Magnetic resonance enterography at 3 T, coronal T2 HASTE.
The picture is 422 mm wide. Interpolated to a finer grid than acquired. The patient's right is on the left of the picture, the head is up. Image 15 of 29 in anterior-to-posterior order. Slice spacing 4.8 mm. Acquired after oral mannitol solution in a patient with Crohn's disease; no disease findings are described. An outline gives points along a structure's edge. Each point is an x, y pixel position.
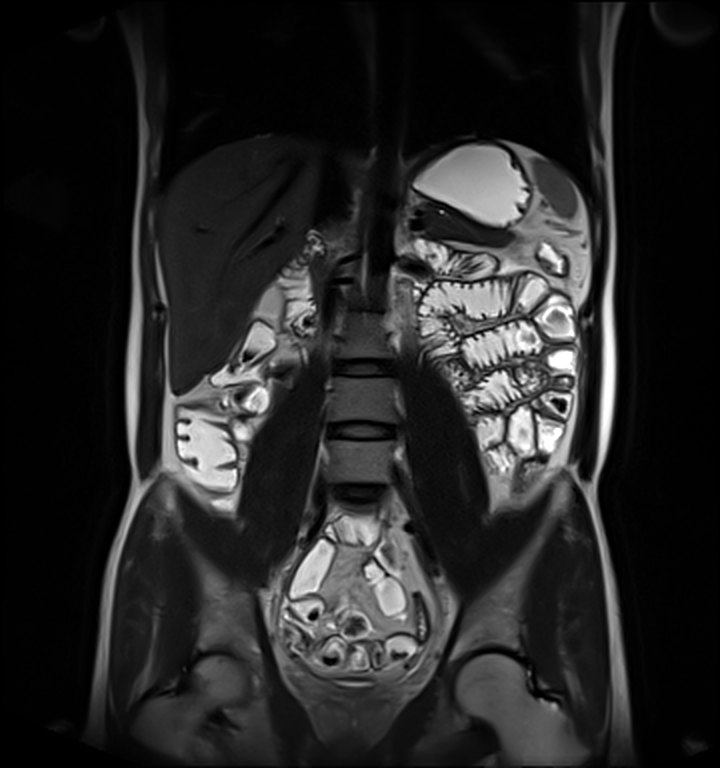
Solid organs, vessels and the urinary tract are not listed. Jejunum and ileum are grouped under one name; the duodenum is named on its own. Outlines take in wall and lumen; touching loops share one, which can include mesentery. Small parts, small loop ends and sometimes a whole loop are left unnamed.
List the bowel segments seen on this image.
The slice passes through the stomach on the left side, the duodenum on both sides, the jejunum/ileum on both sides, the ascending colon on the right side, the transverse colon on the left side, the descending colon on the left side and the sigmoid colon on the left side.
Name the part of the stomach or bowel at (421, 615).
Sigmoid colon.
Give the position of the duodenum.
Outline 308,230 315,230 323,238 325,253 311,264 319,306 319,333 311,343 302,343 280,327 284,300 274,278 300,249; outline 416,234 451,242 459,250 457,267 449,275 434,281 421,299 414,299 412,295 414,280 427,278 430,270 412,253 410,242.
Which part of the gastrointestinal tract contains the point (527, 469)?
Descending colon.